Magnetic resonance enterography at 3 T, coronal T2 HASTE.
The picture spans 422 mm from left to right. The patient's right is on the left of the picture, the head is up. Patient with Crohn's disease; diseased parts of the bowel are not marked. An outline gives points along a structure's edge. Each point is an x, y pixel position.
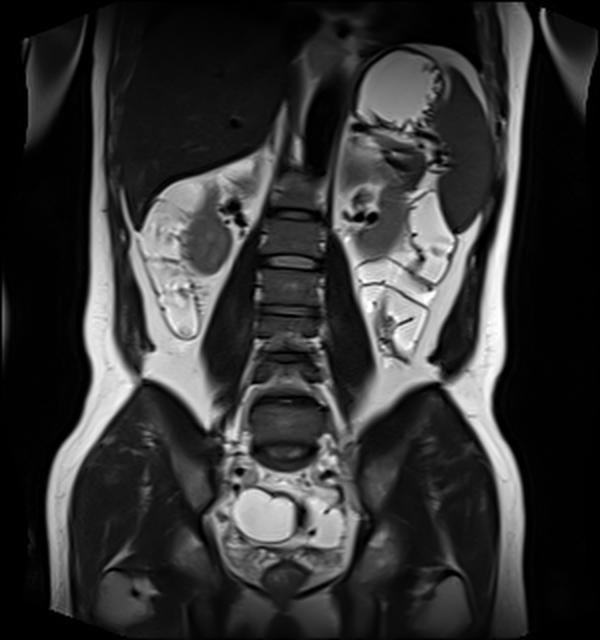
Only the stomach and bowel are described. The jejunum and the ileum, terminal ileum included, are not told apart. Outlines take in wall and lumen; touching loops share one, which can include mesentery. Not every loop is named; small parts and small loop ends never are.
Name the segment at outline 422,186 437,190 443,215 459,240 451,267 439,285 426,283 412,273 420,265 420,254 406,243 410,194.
Descending colon.
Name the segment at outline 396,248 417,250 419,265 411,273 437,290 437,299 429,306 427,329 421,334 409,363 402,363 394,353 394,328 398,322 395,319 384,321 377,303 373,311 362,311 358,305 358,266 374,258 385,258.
Jejunum/ileum.
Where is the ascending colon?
Outline 186,176 197,178 205,188 203,205 181,234 181,265 195,286 201,327 195,339 180,341 170,333 158,309 136,245 136,230 156,192 172,180.
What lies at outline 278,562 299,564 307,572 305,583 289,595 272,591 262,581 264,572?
Rectum.
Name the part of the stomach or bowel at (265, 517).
Sigmoid colon.
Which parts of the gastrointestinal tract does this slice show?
Seen on this image: the stomach to the left of the midline, the duodenum to the right of the midline, the jejunum/ileum to the left of the midline, the ascending colon to the right of the midline, the descending colon to the left of the midline, the sigmoid colon on both sides of the midline and the rectum.